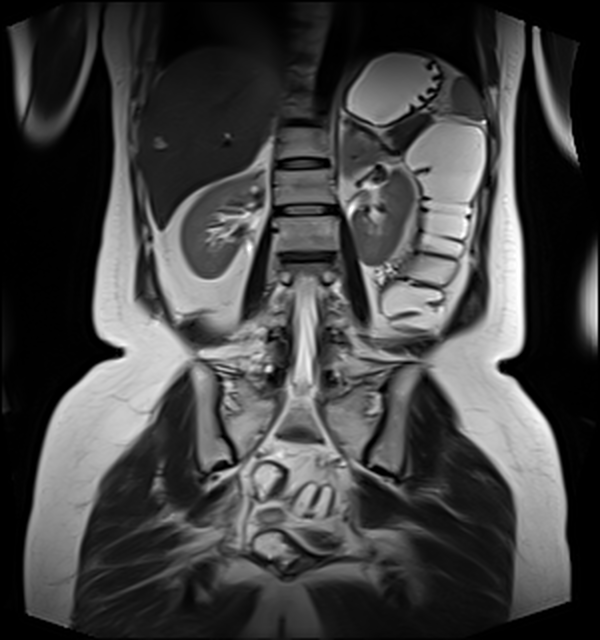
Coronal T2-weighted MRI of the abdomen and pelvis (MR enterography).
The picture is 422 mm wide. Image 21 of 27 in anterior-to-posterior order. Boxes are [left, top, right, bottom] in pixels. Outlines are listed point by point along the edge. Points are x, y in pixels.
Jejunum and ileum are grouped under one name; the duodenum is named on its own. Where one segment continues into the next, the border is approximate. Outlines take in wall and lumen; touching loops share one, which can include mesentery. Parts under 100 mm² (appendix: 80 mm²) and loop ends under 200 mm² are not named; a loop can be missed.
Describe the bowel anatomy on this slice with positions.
Seen on this image: the stomach on the left side, the descending colon on the left side, the sigmoid colon and the rectum.
The stomach is seen at box [342, 50, 443, 127].
The descending colon occupies outline 438,120 459,120 481,126 487,136 487,159 473,198 465,251 459,258 455,277 443,288 445,301 437,325 429,331 396,331 378,309 378,290 396,273 398,264 410,251 410,242 416,233 420,192 414,174 404,163 404,154 412,142.
The sigmoid colon occupies outline 262,460 279,462 289,470 288,492 293,492 306,482 329,484 335,490 331,513 327,517 302,517 292,511 288,502 283,499 258,501 254,497 250,474 252,468.
The rectum occupies box [250, 528, 301, 565].